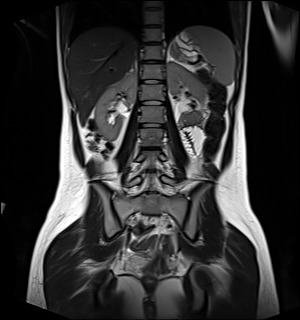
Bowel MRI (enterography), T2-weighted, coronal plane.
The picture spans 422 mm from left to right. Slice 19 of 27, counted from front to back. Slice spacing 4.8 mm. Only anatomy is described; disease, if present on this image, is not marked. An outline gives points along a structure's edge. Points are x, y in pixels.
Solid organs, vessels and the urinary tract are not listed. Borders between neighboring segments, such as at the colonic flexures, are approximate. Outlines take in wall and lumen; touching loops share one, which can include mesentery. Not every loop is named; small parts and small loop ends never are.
Seen on this image: the stomach on the patient's left, the small intestine on the patient's left, the ascending colon on the patient's right, the descending colon on the patient's left, the sigmoid colon and the rectum.
Stomach: outline 184,28 187,28 189,35 199,49 197,59 195,61 186,59 178,51 173,39 173,37.
The small intestine is seen at outline 184,97 194,98 198,102 199,109 195,112 181,115 178,120 184,125 199,125 207,135 202,144 202,155 194,163 191,162 192,159 183,146 179,129 174,119 174,108 178,101.
The ascending colon is seen at outline 91,115 94,116 95,122 97,125 97,132 113,147 113,150 108,154 108,159 105,159 100,152 95,152 88,149 86,145 86,122.
The descending colon is seen at outline 200,68 206,69 218,83 226,87 226,109 224,113 225,127 216,155 210,162 205,162 203,156 203,144 208,136 203,128 206,123 204,122 209,115 208,101 210,98 208,95 208,90 196,76 196,72.
Sigmoid colon, 2 separate parts: outline 139,220 141,220 142,224 147,227 154,223 157,224 156,227 145,235 150,237 153,234 156,234 156,243 152,248 148,247 145,251 133,251 130,248 130,245 134,240 137,240 139,242 143,238 136,236 135,232 131,230 131,227; outline 161,234 168,235 171,238 171,241 173,243 172,256 170,256 164,251 158,250 158,242.
The rectum is seen at outline 142,275 154,276 156,278 155,283 152,286 145,284 140,280 140,277.